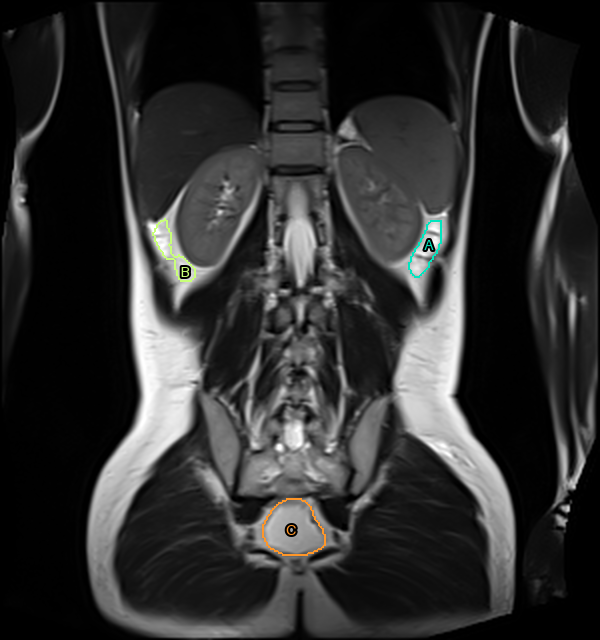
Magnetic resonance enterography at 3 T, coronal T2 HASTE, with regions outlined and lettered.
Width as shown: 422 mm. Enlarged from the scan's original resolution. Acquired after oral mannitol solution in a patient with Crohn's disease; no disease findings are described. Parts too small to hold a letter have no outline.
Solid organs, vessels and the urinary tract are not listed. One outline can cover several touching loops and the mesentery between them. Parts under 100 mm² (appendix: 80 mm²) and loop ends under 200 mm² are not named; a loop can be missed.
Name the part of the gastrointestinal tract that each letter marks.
A: descending colon
B: ascending colon
C: rectum